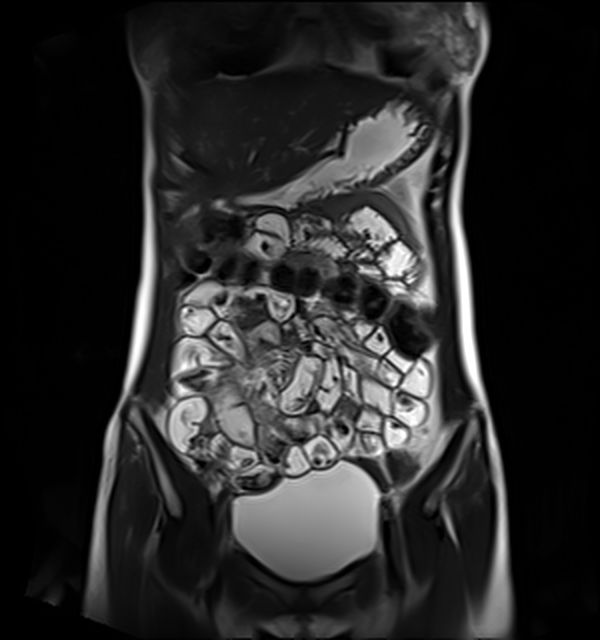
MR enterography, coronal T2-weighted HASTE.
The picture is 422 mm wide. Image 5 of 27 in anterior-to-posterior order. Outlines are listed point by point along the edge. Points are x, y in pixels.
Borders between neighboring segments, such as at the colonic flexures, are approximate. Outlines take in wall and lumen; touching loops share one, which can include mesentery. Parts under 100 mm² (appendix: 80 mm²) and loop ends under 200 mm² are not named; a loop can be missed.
The stomach occupies outline 396,94 419,96 431,106 435,116 435,133 429,147 397,177 373,189 350,191 333,199 306,203 289,213 277,209 238,211 232,205 236,194 283,182 322,154 335,150 342,139 344,126 352,118 377,108 386,98.
The jejunum/ileum lies in 2 separate regions: outline 204,278 215,278 234,288 257,284 262,288 275,286 287,290 295,296 297,307 308,316 333,314 336,306 332,302 340,306 355,306 362,318 385,330 387,341 402,358 425,358 429,362 431,391 425,398 427,413 423,421 411,428 403,447 390,447 379,457 340,455 325,469 310,469 301,477 284,475 265,495 240,495 225,483 216,487 210,474 196,471 192,460 176,451 166,435 166,414 172,399 170,360 174,342 182,335 178,308 182,294, excluding the area inside outline 348,340 349,340 350,342 355,342 358,346 361,346 361,347 363,348 363,351 358,351 357,349 354,349 353,347 350,347 350,344 348,343 and outline 216,384 219,386 219,389 213,394 213,401 210,401 210,398 208,397 206,399 202,392 211,390; outline 350,194 383,196 401,212 409,226 409,235 419,246 417,255 423,266 423,275 415,289 392,295 387,287 381,283 378,285 379,281 370,283 349,271 338,273 338,264 331,255 311,249 290,249 275,259 262,259 246,251 244,218 262,212 281,212 288,218 295,218 308,204, excluding the area inside outline 374,206 377,206 378,208 381,208 381,209 383,210 387,215 384,215 384,214 382,213 379,209 376,209.
The ascending colon lies at outline 190,206 203,212 201,229 209,244 213,265 207,273 196,275 193,285 174,287 172,268 180,263 178,224 182,214.
The transverse colon lies at outline 206,202 211,202 216,210 239,214 243,218 243,237 237,249 264,262 275,262 285,254 286,258 305,260 318,274 337,276 349,272 358,280 383,286 394,300 409,300 414,310 419,310 424,304 433,304 437,310 437,335 433,338 431,351 427,355 402,357 388,341 386,328 373,319 362,317 355,303 294,295 267,279 260,279 253,285 218,281 212,273 212,246 202,229 202,206.
Sigmoid colon, 2 separate parts: outline 348,456 371,458 381,468 383,479 387,484 387,493 385,495 380,493 378,482 357,463 348,461 346,459; outline 390,448 405,448 417,458 417,473 405,485 396,485 390,479 384,461 384,454.